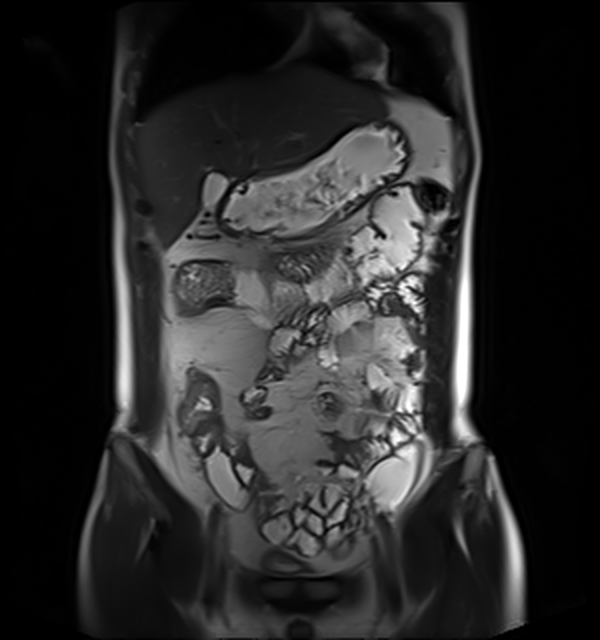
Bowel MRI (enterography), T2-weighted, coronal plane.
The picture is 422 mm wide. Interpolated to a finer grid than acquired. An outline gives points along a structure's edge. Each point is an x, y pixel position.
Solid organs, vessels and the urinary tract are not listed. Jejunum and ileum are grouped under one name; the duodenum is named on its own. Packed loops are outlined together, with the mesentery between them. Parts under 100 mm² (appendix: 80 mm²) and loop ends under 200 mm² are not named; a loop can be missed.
{"stomach": "outline 370,120 393,120 401,124 411,146 411,155 405,173 374,193 355,213 333,227 285,245 252,241 239,235 232,237 220,229 216,221 216,202 230,182 250,174 269,174 297,166 321,152 348,128", "small intestine": "outline 410,340 427,354 423,378 423,425 415,437 396,445 389,453 370,461 363,468 345,517 327,530 325,547 315,557 302,557 295,551 264,541 258,533 251,507 234,511 212,491 204,477 200,458 190,440 180,433 176,419 176,410 186,395 184,372 188,366 199,368 217,382 219,413 225,435 241,436 247,440 257,467 285,496 287,503 293,504 306,492 315,492 326,483 326,478 316,467 318,460 334,461 324,435 326,432 335,430 344,438 353,440 360,435 360,424 366,416 384,415 372,403 372,394 364,381 366,368 377,364 392,382 409,384 412,381 406,373 406,366 398,359 400,348; outline 412,270 419,270 427,276 427,329 423,335 410,335 404,320 397,315 376,315 369,327 352,327 337,338 337,369 324,369 316,359 316,352 310,349 299,359 289,362 289,371 281,381 267,384 265,403 273,408 271,417 263,421 246,417 246,410 240,403 240,392 254,385 258,372 268,359 272,322 281,324 306,310 335,306 361,294 376,278 399,278; outline 324,242 333,244 335,259 329,269 309,283 290,281 264,269 268,252; outline 322,392 335,394 343,404 341,413 335,419 328,419 318,411 316,400", "ascending colon": "outline 186,258 193,260 195,275 209,300 207,311 195,315 182,315 172,293 172,276 178,264", "transverse colon": "outline 418,178 433,178 441,182 449,190 449,207 445,213 431,218 421,234 421,255 399,275 376,277 371,285 349,299 342,299 335,305 306,309 281,323 262,317 259,309 235,305 208,309 210,300 196,275 194,258 227,260 240,266 267,270 290,282 309,284 332,267 336,259 334,246 345,244 350,234 368,221 368,206 376,194 398,182 415,182", "sigmoid colon": "outline 410,438 423,444 423,467 415,487 391,513 370,513 367,521 355,532 351,551 341,559 334,557 326,545 326,534 346,517 352,500 360,491 362,476 376,460"}